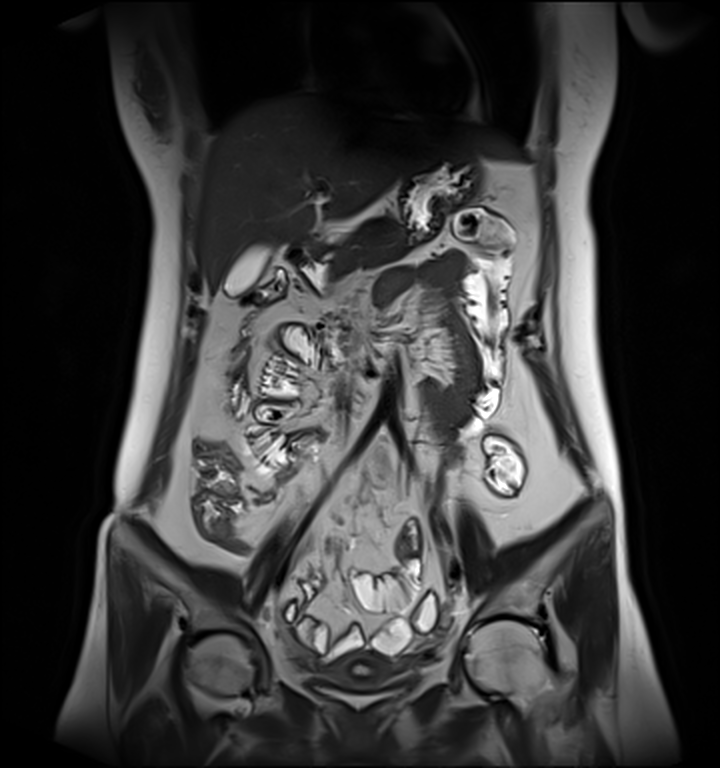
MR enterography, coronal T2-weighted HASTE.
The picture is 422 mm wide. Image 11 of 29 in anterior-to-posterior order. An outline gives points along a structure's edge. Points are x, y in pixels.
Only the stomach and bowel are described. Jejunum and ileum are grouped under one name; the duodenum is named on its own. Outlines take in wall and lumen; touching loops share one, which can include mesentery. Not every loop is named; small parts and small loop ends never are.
This slice shows the stomach on both sides of the midline, the small intestine on both sides of the midline, the appendix on the patient's right, the cecum on the patient's right, the ascending colon on the patient's right, the transverse colon on both sides of the midline, the descending colon on the patient's left and the sigmoid colon on the patient's left.
The stomach lies in 2 separate regions: outline (308, 246) (329, 250) (333, 254) (331, 279) (335, 289) (327, 297) (316, 295) (288, 261) (296, 252) (305, 254); outline (442, 158) (475, 160) (485, 174) (483, 191) (475, 203) (452, 213) (437, 237) (416, 243) (400, 219) (398, 190) (410, 174).
The small intestine appears in 3 parts: outline (282, 322) (308, 326) (325, 322) (341, 326) (347, 333) (343, 344) (345, 363) (335, 371) (306, 369) (301, 382) (301, 411) (281, 424) (284, 432) (325, 430) (327, 437) (319, 459) (304, 461) (291, 479) (276, 483) (273, 477) (256, 471) (256, 460) (244, 441) (244, 422) (236, 421) (226, 411) (226, 402) (230, 384) (242, 374) (249, 389) (256, 391) (262, 366) (270, 355) (266, 338); outline (412, 516) (421, 526) (423, 571) (421, 597) (409, 614) (409, 623) (415, 632) (409, 647) (395, 657) (384, 657) (366, 647) (326, 661) (300, 645) (292, 637) (290, 626) (280, 610) (290, 598) (302, 597) (298, 580) (306, 575) (312, 564) (323, 570) (325, 585) (307, 604) (305, 611) (325, 622) (332, 638) (337, 638) (352, 622) (361, 624) (366, 636) (371, 636) (386, 623) (388, 616) (385, 613) (370, 613) (358, 605) (348, 583) (348, 570) (357, 568) (381, 574) (397, 566) (394, 542) (402, 524); outline (446, 250) (465, 254) (471, 264) (471, 273) (457, 288) (453, 301) (481, 348) (485, 384) (473, 394) (471, 409) (475, 415) (459, 434) (463, 459) (451, 467) (442, 459) (442, 446) (432, 433) (430, 416) (418, 389) (424, 378) (435, 378) (442, 386) (449, 386) (456, 367) (448, 332) (424, 321) (418, 311) (418, 302) (428, 288) (408, 291) (399, 305) (383, 315) (372, 303) (372, 288) (384, 270) (396, 264) (409, 264) (419, 270) (424, 260).
The appendix lies at outline (230, 534) (236, 540) (251, 542) (253, 546) (251, 555) (238, 557) (228, 553) (223, 547) (216, 545) (218, 540) (227, 538).
The cecum is seen at outline (202, 492) (227, 506) (229, 535) (215, 543) (206, 541) (198, 533) (192, 519) (190, 500).
Ascending colon: outline (194, 438) (225, 442) (243, 466) (239, 474) (239, 497) (227, 505) (205, 491) (194, 495) (198, 487) (198, 472) (192, 463).
The transverse colon lies in 2 separate regions: outline (278, 266) (285, 268) (289, 287) (281, 299) (261, 306) (261, 313) (255, 316) (249, 330) (251, 347) (245, 369) (236, 375) (230, 369) (230, 356) (240, 341) (236, 326) (246, 311) (238, 300) (248, 292) (263, 288) (272, 270); outline (472, 206) (489, 206) (505, 216) (517, 241) (507, 286) (509, 323) (503, 332) (505, 385) (501, 405) (489, 418) (487, 429) (468, 441) (462, 432) (476, 415) (472, 409) (474, 394) (486, 385) (484, 356) (482, 336) (474, 331) (462, 291) (474, 264) (470, 248) (452, 237) (450, 218) (458, 210).
The descending colon occupies outline (488, 432) (509, 436) (521, 448) (525, 458) (527, 475) (519, 495) (513, 499) (496, 497) (482, 479) (486, 471) (486, 456) (480, 444).
Sigmoid colon: outline (428, 588) (433, 588) (439, 596) (441, 615) (431, 633) (420, 635) (410, 623) (410, 614).